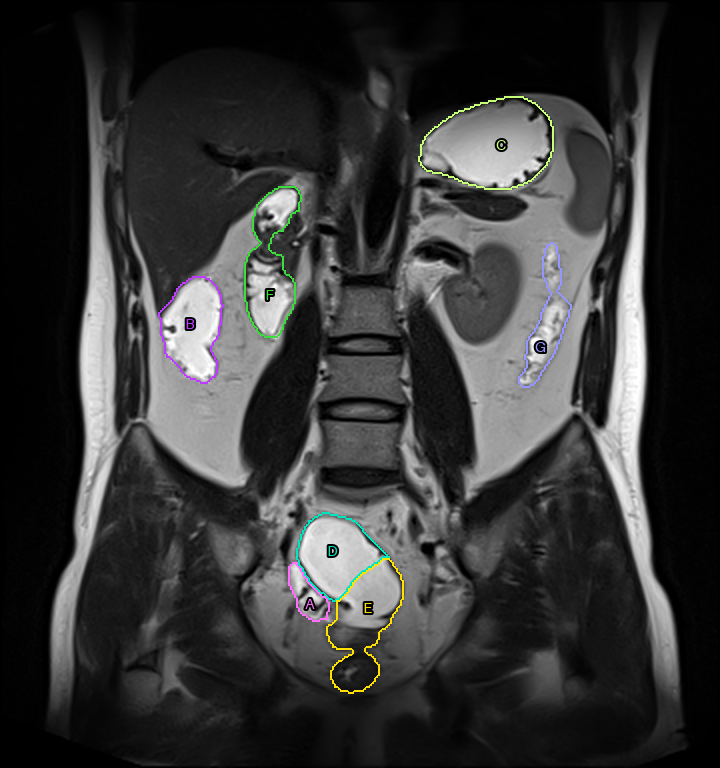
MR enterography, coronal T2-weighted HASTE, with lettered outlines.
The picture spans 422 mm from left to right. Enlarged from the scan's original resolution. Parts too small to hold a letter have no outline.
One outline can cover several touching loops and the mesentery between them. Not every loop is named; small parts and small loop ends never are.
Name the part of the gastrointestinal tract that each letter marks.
A: small bowel
B: ascending colon
C: stomach
D: sigmoid colon
E: rectum
F: duodenum
G: descending colon